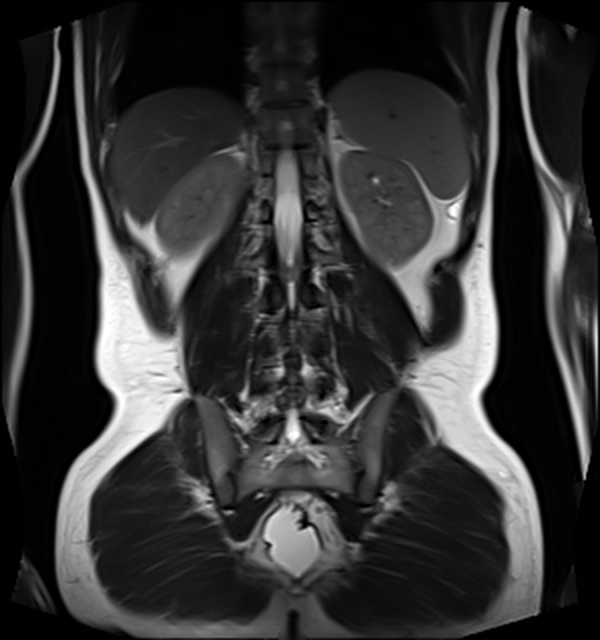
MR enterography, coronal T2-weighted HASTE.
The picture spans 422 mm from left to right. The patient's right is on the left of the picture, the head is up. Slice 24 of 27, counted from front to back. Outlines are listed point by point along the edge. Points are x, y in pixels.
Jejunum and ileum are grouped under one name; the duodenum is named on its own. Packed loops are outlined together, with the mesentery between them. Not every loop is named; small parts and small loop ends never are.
Stomach and bowel:
- Rectum: outline 286,502 299,504 307,512 309,519 319,528 325,548 317,567 299,581 288,577 266,557 260,537 264,518 278,504